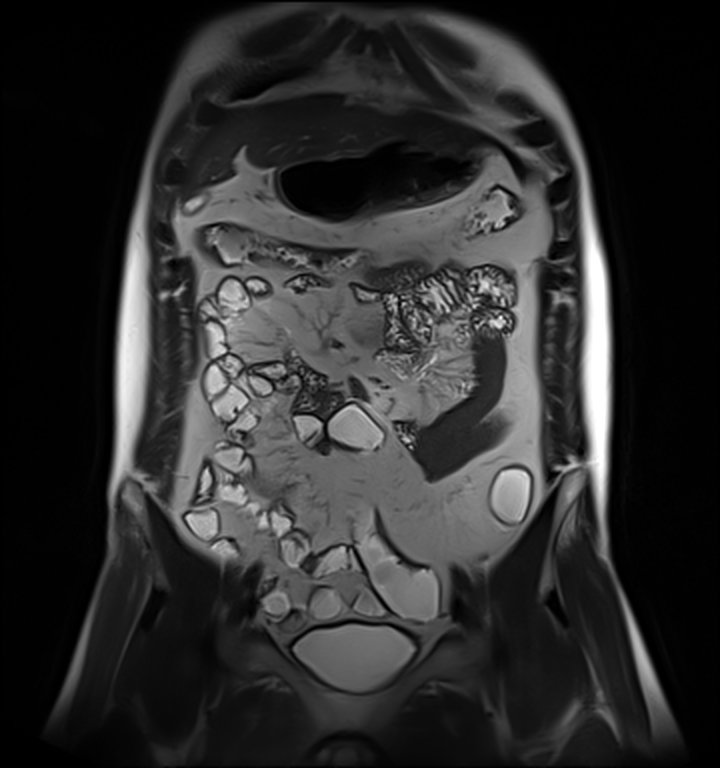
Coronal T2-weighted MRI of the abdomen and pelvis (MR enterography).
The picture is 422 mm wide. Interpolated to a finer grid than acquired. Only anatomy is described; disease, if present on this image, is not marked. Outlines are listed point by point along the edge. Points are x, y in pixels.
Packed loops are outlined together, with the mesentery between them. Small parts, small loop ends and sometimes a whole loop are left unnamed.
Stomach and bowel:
- Stomach: outline 470,134 479,134 485,142 479,177 463,191 431,205 326,223 292,211 278,199 274,189 276,172 300,158 355,152 388,136 407,136 430,146 445,146 459,144
- Small intestine: outline 224,276 261,276 273,286 271,297 256,301 227,324 229,349 244,362 281,360 288,350 295,350 306,364 327,376 332,388 347,394 350,378 357,378 365,386 367,399 348,397 325,418 325,455 298,441 290,421 291,395 256,397 253,405 259,410 259,423 251,432 249,448 255,471 245,480 252,500 262,506 283,500 291,508 295,527 309,534 314,552 338,542 353,544 363,573 342,571 312,579 290,569 278,555 278,540 269,531 256,529 254,518 243,507 223,501 214,501 213,505 219,512 221,535 235,538 239,544 235,561 214,555 208,544 194,537 182,523 182,514 194,493 198,468 224,435 222,424 208,409 200,389 208,358 196,313 198,302 213,292; outline 264,576 275,576 279,587 289,594 298,608 304,605 310,590 318,584 331,586 346,598 351,598 358,588 367,584 387,613 379,619 346,613 325,623 306,623 301,627 276,625 268,621 258,605 258,588; outline 300,272 333,278 333,281 329,287 299,295 286,291 284,282; outline 408,260 423,260 432,270 446,262 462,266 495,264 513,270 517,280 517,303 513,308 517,325 505,340 507,369 503,393 493,408 494,414 507,420 507,433 501,443 437,481 424,477 422,468 398,441 392,424 394,420 413,420 425,426 451,408 462,397 458,384 472,377 472,350 467,341 458,337 458,322 446,319 433,328 431,343 425,350 425,367 419,373 398,375 380,355 384,310 377,303 358,303 348,287 368,268
- Transverse colon: outline 210,222 235,222 262,236 322,248 359,246 373,252 381,263 329,277 314,275 305,269 259,263 222,267 208,259 194,241 196,230; outline 492,184 503,184 513,190 523,202 523,215 501,231 464,239 460,235 462,220
- Descending colon: outline 512,464 527,466 533,476 533,495 525,519 504,525 490,511 488,490 498,470
- Sigmoid colon: outline 346,402 361,404 383,428 385,439 377,449 344,451 328,441 324,429 326,420; outline 370,508 377,510 387,537 404,556 437,570 443,597 441,615 435,621 425,625 402,621 370,589 352,541 356,514